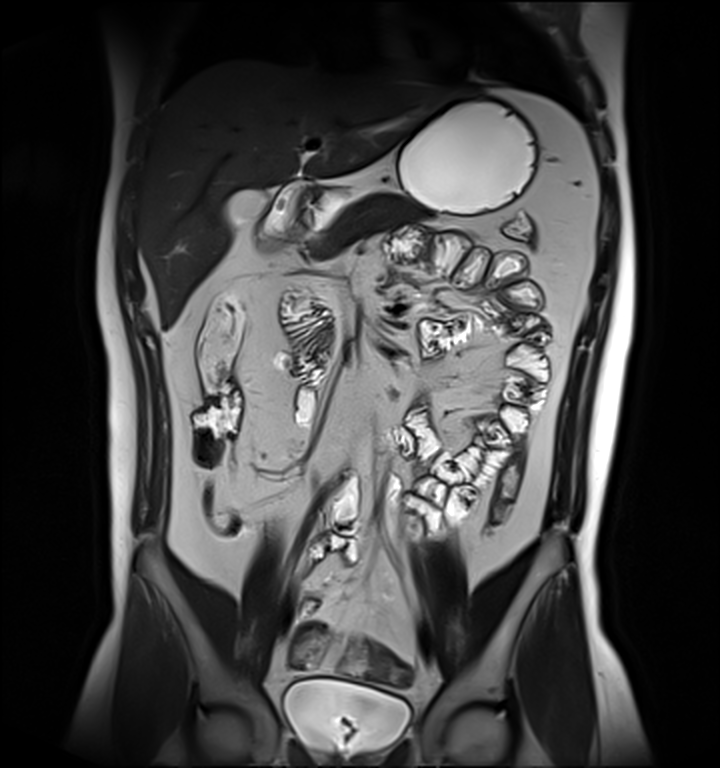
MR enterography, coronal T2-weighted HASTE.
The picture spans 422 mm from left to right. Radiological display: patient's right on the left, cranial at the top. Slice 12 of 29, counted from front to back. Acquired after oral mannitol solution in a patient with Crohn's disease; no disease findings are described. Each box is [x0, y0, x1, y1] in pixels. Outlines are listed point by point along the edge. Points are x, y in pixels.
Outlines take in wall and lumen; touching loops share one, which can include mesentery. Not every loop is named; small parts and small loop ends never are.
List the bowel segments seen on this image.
Seen on this image: the stomach on both sides of the midline, the duodenum to the right of the midline, the jejunum/ileum on both sides of the midline, the appendix to the right of the midline, the cecum to the right of the midline, the ascending colon to the right of the midline, the transverse colon on both sides of the midline, the descending colon to the left of the midline and the sigmoid colon on both sides of the midline.
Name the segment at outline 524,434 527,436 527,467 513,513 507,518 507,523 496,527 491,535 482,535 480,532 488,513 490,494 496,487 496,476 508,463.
Descending colon.
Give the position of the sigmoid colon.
Box [286, 620, 331, 671]; box [334, 632, 417, 689].
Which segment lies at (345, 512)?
Jejunum/ileum.